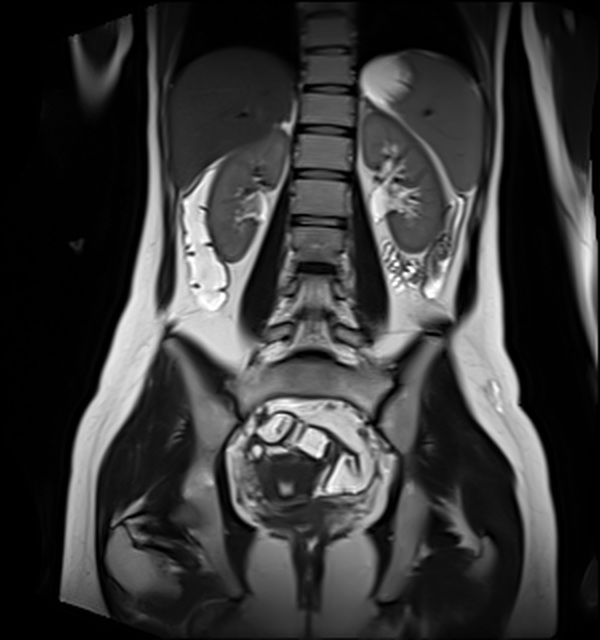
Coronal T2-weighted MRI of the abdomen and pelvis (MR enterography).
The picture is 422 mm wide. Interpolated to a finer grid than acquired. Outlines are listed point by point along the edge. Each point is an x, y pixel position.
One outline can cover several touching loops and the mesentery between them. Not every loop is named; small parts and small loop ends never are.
The stomach is seen at outline 384,54 397,54 411,72 409,91 391,104 393,113 374,107 362,95 358,85 362,66.
The small intestine lies at outline 384,238 391,240 404,256 423,258 425,273 417,289 403,293 392,289 380,257 380,246.
The ascending colon lies at outline 210,168 215,173 207,192 207,229 215,253 229,268 231,276 227,301 211,313 198,307 188,287 180,225 182,196.
The descending colon occupies outline 452,190 465,196 465,217 443,289 435,299 426,299 420,291 426,275 426,256 430,248 448,231 448,196.
Sigmoid colon: outline 278,410 293,412 306,424 323,426 360,456 371,456 377,462 373,483 359,495 326,493 324,482 330,471 329,463 316,461 295,447 279,443 268,445 258,439 258,424.
The rectum lies at outline 310,530 319,530 323,539 315,551 308,553 300,543 300,536.